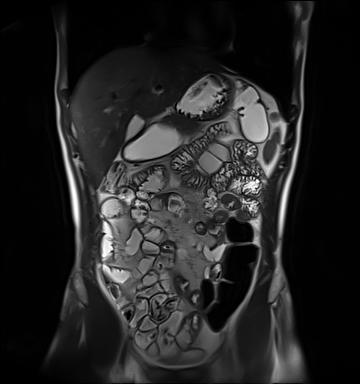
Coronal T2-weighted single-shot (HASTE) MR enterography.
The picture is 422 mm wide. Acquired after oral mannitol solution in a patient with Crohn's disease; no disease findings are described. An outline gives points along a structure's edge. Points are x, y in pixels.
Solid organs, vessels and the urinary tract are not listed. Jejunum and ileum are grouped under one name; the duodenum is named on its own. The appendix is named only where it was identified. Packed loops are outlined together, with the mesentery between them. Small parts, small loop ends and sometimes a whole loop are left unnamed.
The stomach lies in 2 separate regions: outline 153,122 162,122 175,127 184,138 182,144 171,153 154,160 136,163 124,160 121,156 124,144; outline 209,72 220,73 235,80 234,94 228,111 218,119 207,121 190,119 177,113 174,105 187,86 201,75.
The small intestine (jejunum and ileum) is seen at outline 219,122 226,124 225,131 198,156 196,167 203,174 212,175 225,163 231,160 230,147 236,139 244,139 255,144 258,149 256,159 265,175 259,199 259,213 257,217 244,221 235,217 233,211 229,212 229,217 224,224 224,234 228,245 220,260 221,275 217,281 213,281 210,278 203,276 205,268 210,266 212,263 204,257 201,249 206,244 213,244 215,240 207,233 198,234 194,230 194,225 197,222 205,222 213,215 213,213 204,208 203,193 200,190 184,186 170,178 161,192 178,193 186,206 184,212 178,216 163,208 151,210 148,216 156,226 164,230 167,238 176,245 174,262 168,270 171,289 174,289 172,281 176,275 185,278 189,283 189,292 194,290 200,292 200,310 203,312 203,316 202,325 187,350 180,351 176,355 167,358 151,356 134,342 135,329 129,326 127,320 120,312 104,284 100,270 101,262 99,255 99,206 104,199 117,195 123,188 128,186 134,173 155,164 162,164 169,170 170,161 173,155 182,146 200,137 211,125, excluding the area inside outline 220,205 221,205 223,207 223,208 219,208, outline 125,214 129,216 134,224 125,240 125,250 132,256 139,251 142,254 136,265 136,270 140,277 135,286 132,297 126,295 121,286 132,277 132,272 128,268 111,264 115,256 115,247 113,226 109,220 118,218 and outline 182,296 184,296 189,303 198,310 193,310 188,313 185,313 180,306 182,302.
The transverse colon appears in 3 parts: outline 116,161 121,161 125,164 126,172 129,176 128,181 125,185 121,186 115,193 101,192 100,187 106,172; outline 232,129 235,139 229,147 230,160 225,162 212,174 206,174 201,171 197,164 199,156 211,144 218,142 222,136; outline 237,79 241,79 251,84 258,91 260,98 255,102 241,106 235,110 233,108 233,99 236,89 235,82.
The descending colon appears in 2 parts: outline 231,217 247,222 252,226 253,239 251,243 258,247 258,257 249,290 243,301 219,331 213,331 205,319 204,313 216,299 216,283 222,275 221,260 226,248 232,243 228,240 225,232 225,224; outline 260,99 267,108 269,134 263,142 254,143 241,135 237,120 237,110 255,103.
The sigmoid colon is seen at outline 203,278 208,278 213,282 215,299 206,308 204,312 201,310 200,289 200,282.